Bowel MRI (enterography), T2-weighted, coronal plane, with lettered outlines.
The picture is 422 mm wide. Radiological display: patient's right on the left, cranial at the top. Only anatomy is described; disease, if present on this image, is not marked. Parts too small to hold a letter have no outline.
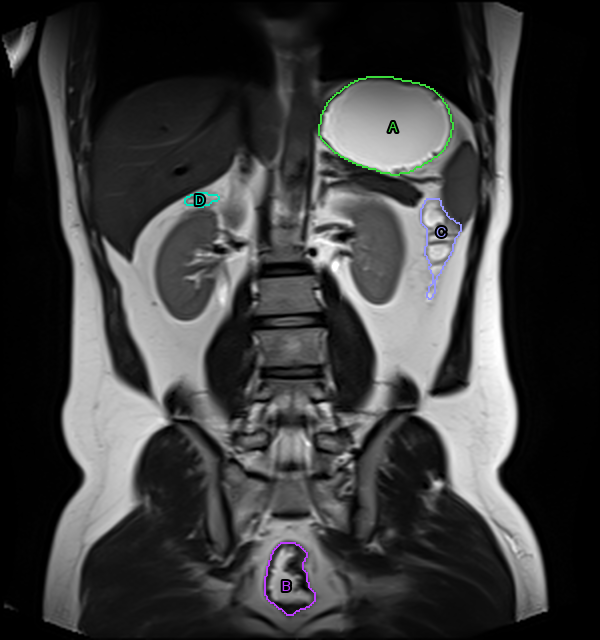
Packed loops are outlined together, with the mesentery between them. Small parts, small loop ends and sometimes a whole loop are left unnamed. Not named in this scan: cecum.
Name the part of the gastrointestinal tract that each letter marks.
A: stomach
B: rectum
C: descending colon
D: duodenum